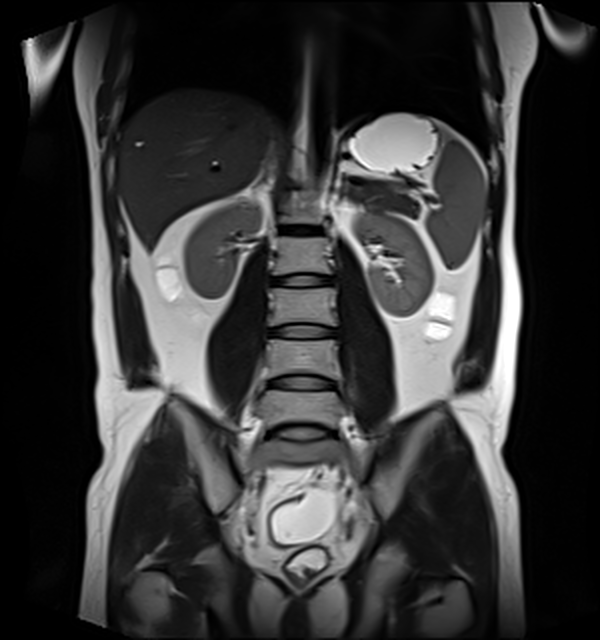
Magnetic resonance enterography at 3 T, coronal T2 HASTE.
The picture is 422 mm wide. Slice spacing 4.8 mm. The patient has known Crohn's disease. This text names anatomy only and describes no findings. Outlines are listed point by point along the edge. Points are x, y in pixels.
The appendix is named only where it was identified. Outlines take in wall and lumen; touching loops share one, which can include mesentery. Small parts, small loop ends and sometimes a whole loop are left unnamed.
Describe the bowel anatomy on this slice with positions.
Stomach: outline 392,110 427,116 437,126 439,149 423,169 405,175 386,175 360,167 344,153 342,140 356,126.
The ascending colon lies at outline 162,254 173,258 183,284 181,295 171,303 162,297 154,281 156,258.
The descending colon occupies outline 436,290 449,292 455,298 455,317 451,322 449,337 441,341 428,341 424,337 424,324 428,319 426,300.
Rectum: outline 306,486 321,486 335,498 337,519 319,540 333,556 331,565 305,587 296,587 280,569 292,550 276,549 268,543 266,516 280,500 295,496.